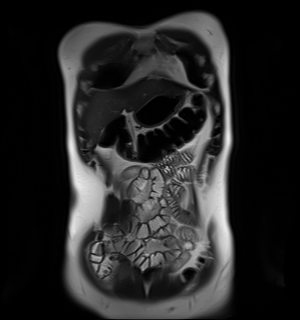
Magnetic resonance enterography at 3 T, coronal T2 HASTE: 6 slices, ordered from front to back.
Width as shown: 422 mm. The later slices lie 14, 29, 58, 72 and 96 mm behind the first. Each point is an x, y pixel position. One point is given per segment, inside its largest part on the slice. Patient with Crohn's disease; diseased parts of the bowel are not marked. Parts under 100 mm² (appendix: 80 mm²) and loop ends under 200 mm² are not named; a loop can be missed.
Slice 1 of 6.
Stomach (159, 109), small intestine (187, 245), transverse colon (151, 146), sigmoid colon (190, 275).
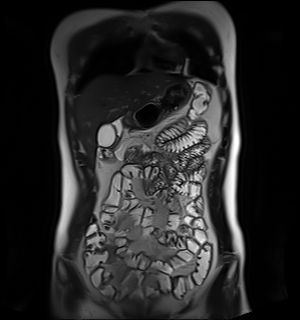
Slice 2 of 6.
Stomach (177, 96), small intestine (187, 219), cecum (96, 243), ascending colon (104, 153), transverse colon (202, 93), sigmoid colon (181, 284).
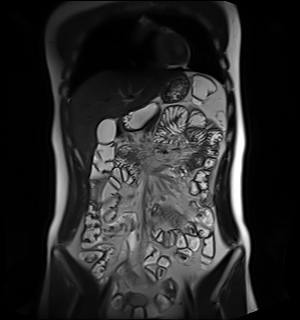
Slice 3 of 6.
Stomach (136, 119), small intestine (203, 185), cecum (88, 237), ascending colon (102, 163), transverse colon (203, 87), sigmoid colon (208, 250).
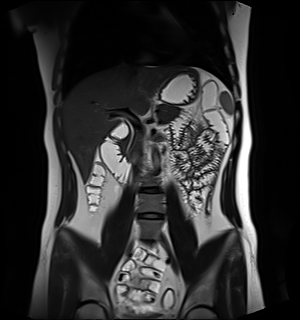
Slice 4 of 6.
Stomach (182, 89), duodenum (110, 152), small intestine (194, 193), ascending colon (93, 189), descending colon (215, 119), sigmoid colon (167, 301).
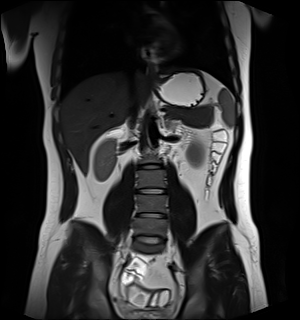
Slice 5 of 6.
Stomach (186, 89), duodenum (119, 133), small intestine (141, 271), descending colon (220, 137), sigmoid colon (137, 295).
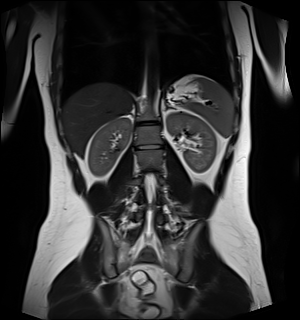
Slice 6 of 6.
Stomach (183, 89), sigmoid colon (139, 276), rectum (147, 311).
Course from stomach to rectum: stomach (slices 1, 2, 3, 4, 5 and 6); duodenum (slices 4 and 5); small intestine (slices 1, 2, 3, 4 and 5); cecum (slices 2 and 3); ascending colon (slices 2, 3 and 4); transverse colon (slices 1, 2 and 3); descending colon (slices 4 and 5); sigmoid colon (slices 1, 2, 3, 4, 5 and 6); rectum (slice 6).